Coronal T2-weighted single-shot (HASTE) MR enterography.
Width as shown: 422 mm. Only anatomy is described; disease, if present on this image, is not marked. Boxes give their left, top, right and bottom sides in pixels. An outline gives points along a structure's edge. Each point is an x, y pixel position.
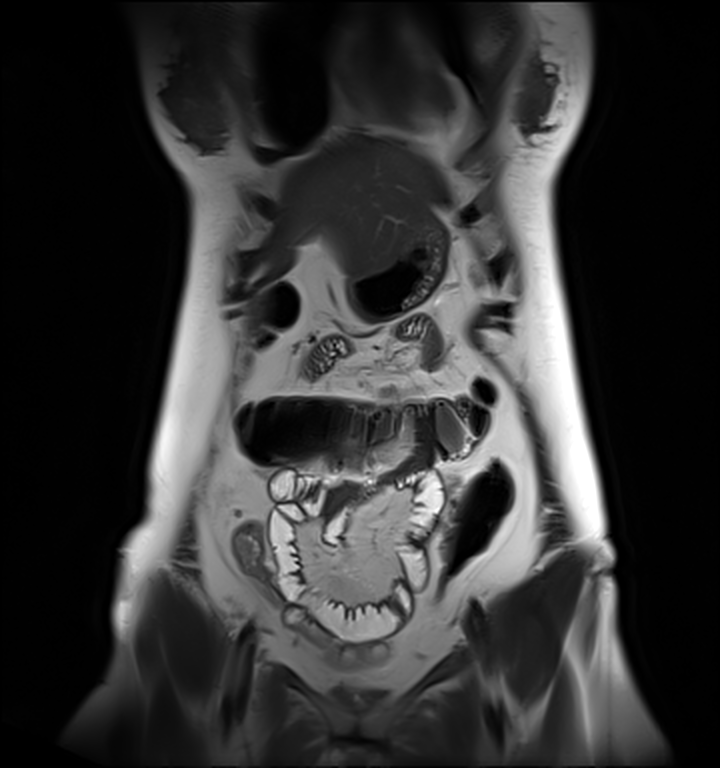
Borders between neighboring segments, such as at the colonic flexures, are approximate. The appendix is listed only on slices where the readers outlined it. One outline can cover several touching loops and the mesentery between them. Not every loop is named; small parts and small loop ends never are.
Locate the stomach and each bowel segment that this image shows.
The stomach is seen at outline (420, 212) (431, 212) (449, 232) (447, 269) (441, 283) (425, 303) (397, 319) (364, 321) (348, 305) (346, 280) (395, 262) (408, 249) (412, 241) (410, 220).
The small intestine appears in 3 parts: outline (404, 460) (428, 466) (439, 462) (435, 467) (444, 478) (459, 478) (459, 487) (451, 496) (457, 499) (451, 502) (453, 507) (448, 503) (443, 508) (439, 527) (427, 544) (429, 581) (415, 594) (411, 619) (387, 638) (389, 657) (371, 667) (338, 669) (328, 661) (327, 647) (312, 643) (282, 623) (282, 606) (266, 597) (266, 586) (261, 581) (242, 573) (236, 565) (230, 536) (246, 520) (266, 525) (268, 512) (274, 507) (266, 493) (266, 482) (278, 464) (337, 482) (351, 478) (350, 472) (369, 472) (376, 466) (389, 470), minus the area inside outline (386, 488) (411, 492) (407, 529) (403, 539) (395, 544) (401, 575) (391, 582) (387, 595) (377, 601) (348, 605) (333, 597) (322, 597) (304, 577) (296, 528) (321, 518) (321, 541) (328, 548) (339, 550) (346, 545) (352, 512), outline (266, 544) (267, 544) (267, 547) (269, 548) (269, 555) (271, 556) (271, 563) (268, 563) (266, 561) and outline (306, 596) (309, 596) (309, 601) (311, 602) (309, 605) (300, 603) (300, 600); box left=300, top=334, right=353, bottom=381; box left=392, top=314, right=447, bottom=373.
Transverse colon, 2 separate parts: box left=232, top=376, right=497, bottom=473; box left=250, top=280, right=301, bottom=331.
The descending colon lies at box left=448, top=460, right=515, bottom=561.
The sigmoid colon occupies outline (446, 530) (455, 547) (473, 563) (449, 582) (445, 595) (438, 601) (436, 588) (442, 567) (438, 546).